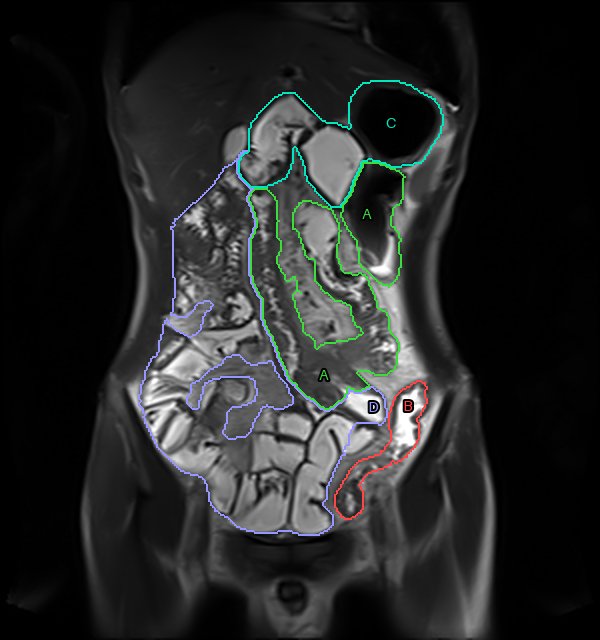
Magnetic resonance enterography at 3 T, coronal T2 HASTE, with regions outlined and lettered.
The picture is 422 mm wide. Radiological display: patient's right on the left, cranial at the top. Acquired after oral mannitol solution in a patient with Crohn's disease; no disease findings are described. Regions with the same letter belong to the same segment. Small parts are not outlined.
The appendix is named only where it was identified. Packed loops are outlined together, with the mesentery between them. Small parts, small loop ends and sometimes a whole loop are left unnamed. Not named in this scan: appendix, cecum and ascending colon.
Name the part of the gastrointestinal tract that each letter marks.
A: transverse colon
B: sigmoid colon
C: stomach
D: jejunum/ileum